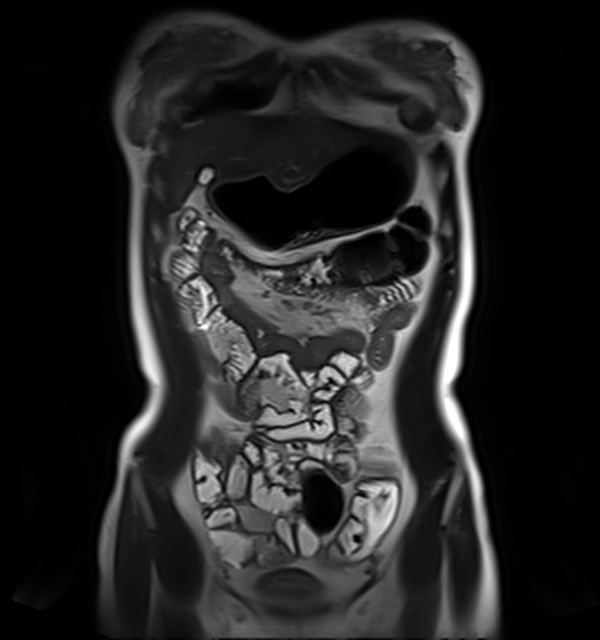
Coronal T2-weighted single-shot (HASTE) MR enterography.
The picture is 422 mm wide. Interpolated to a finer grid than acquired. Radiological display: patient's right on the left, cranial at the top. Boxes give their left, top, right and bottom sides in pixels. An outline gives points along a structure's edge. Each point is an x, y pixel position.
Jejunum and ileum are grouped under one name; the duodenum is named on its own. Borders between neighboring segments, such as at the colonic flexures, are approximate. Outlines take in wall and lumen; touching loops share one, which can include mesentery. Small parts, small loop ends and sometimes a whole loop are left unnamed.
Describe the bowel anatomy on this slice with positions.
The slice passes through the stomach on both sides, the small intestine (jejunum and ileum) on both sides, the cecum on the right side, the transverse colon on both sides, the descending colon on the left side and the sigmoid colon.
Stomach: outline (376, 130) (403, 140) (415, 160) (415, 185) (411, 197) (399, 208) (397, 215) (381, 225) (316, 241) (303, 251) (276, 253) (256, 247) (239, 229) (220, 217) (206, 199) (208, 184) (216, 176) (267, 168) (284, 180) (307, 178) (310, 172) (337, 158) (344, 148) (361, 142).
Small intestine (jejunum and ileum): outline (202, 246) (225, 256) (233, 272) (233, 281) (227, 283) (237, 299) (273, 324) (278, 332) (295, 338) (300, 344) (306, 341) (306, 336) (335, 334) (342, 326) (353, 326) (369, 344) (370, 332) (374, 329) (372, 314) (355, 295) (346, 295) (347, 301) (339, 305) (312, 303) (280, 293) (262, 283) (262, 278) (281, 278) (290, 284) (312, 288) (345, 288) (356, 284) (385, 286) (400, 278) (419, 282) (419, 293) (413, 300) (415, 313) (407, 327) (395, 332) (395, 345) (387, 367) (376, 371) (373, 383) (361, 392) (365, 402) (363, 413) (353, 414) (363, 424) (363, 435) (355, 444) (359, 465) (353, 479) (342, 489) (330, 477) (319, 455) (300, 457) (295, 462) (297, 483) (305, 502) (303, 523) (314, 536) (321, 538) (321, 551) (313, 557) (298, 557) (275, 567) (248, 565) (236, 569) (220, 561) (208, 539) (202, 518) (228, 505) (230, 464) (236, 459) (244, 438) (252, 431) (252, 422) (236, 419) (224, 409) (222, 394) (228, 386) (218, 375) (218, 366) (212, 359) (206, 336) (196, 329) (192, 312) (180, 303) (176, 293) (180, 280) (170, 271) (172, 254) (182, 248) (199, 252), not counting the area inside outline (266, 378) (271, 378) (278, 386) (293, 392) (283, 409) (271, 403) (262, 403) (256, 384) (258, 380) and outline (238, 502) (247, 502) (252, 508) (271, 514) (271, 529) (248, 531) (242, 525) (240, 512) (234, 505).
Cecum: box left=192, top=430, right=239, bottom=509.
The transverse colon lies at outline (412, 204) (421, 204) (431, 216) (431, 235) (427, 238) (429, 257) (419, 273) (394, 279) (385, 285) (356, 283) (314, 287) (290, 283) (281, 277) (258, 279) (247, 271) (236, 269) (213, 247) (202, 245) (199, 251) (184, 247) (182, 236) (176, 229) (178, 216) (186, 208) (195, 208) (217, 232) (218, 240) (223, 238) (231, 242) (248, 258) (266, 264) (289, 264) (314, 252) (329, 252) (346, 238) (370, 230) (385, 230) (396, 221) (400, 210).
The descending colon lies at box left=348, top=442, right=403, bottom=541.
The sigmoid colon appears in 2 parts: outline (314, 456) (321, 458) (327, 475) (341, 486) (343, 496) (343, 515) (327, 533) (314, 533) (304, 523) (306, 502) (304, 490) (298, 483) (296, 462); outline (348, 516) (359, 520) (365, 531) (379, 545) (369, 557) (359, 563) (348, 563) (339, 567) (324, 565) (320, 554) (328, 542) (338, 535).